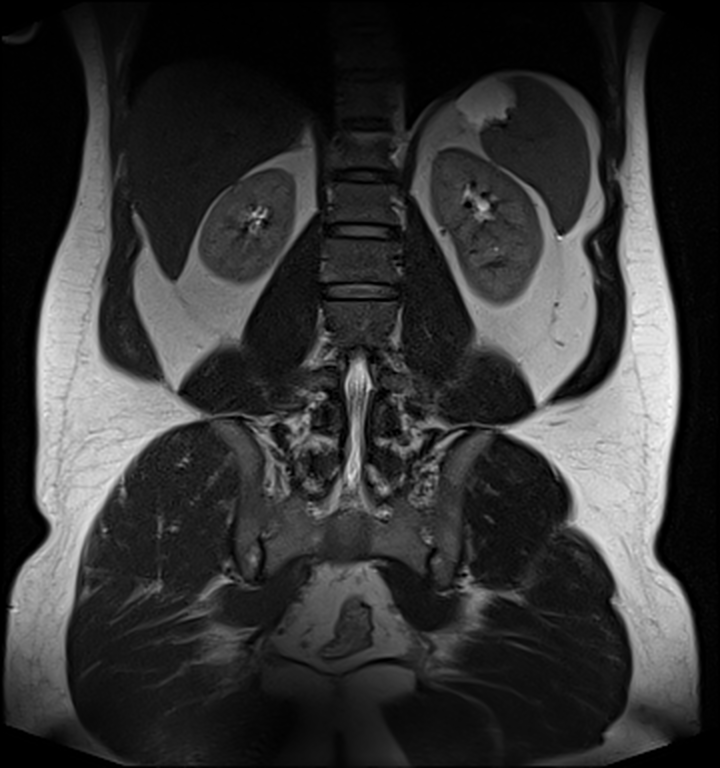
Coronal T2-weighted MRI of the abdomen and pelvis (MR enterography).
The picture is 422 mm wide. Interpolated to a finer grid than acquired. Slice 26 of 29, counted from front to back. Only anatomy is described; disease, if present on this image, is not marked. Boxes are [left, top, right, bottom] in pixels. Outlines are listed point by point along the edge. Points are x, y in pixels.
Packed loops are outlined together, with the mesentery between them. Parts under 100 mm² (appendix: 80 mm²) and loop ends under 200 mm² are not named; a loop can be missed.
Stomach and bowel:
- Stomach: box [454, 76, 517, 129]
- Rectum: box [318, 596, 373, 661]